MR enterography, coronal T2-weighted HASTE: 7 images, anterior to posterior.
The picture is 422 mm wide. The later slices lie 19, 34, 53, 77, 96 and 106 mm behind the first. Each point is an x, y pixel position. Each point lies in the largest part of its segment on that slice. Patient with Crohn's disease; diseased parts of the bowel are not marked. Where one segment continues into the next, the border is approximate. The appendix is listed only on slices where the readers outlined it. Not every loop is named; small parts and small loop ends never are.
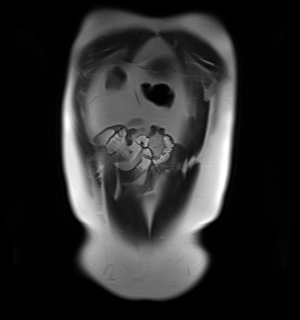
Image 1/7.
Stomach (161, 67), small intestine (145, 165), transverse colon (160, 94).
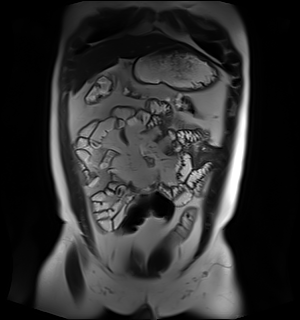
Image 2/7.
Stomach (183, 72), small intestine (188, 166), transverse colon (103, 86), sigmoid colon (160, 207).
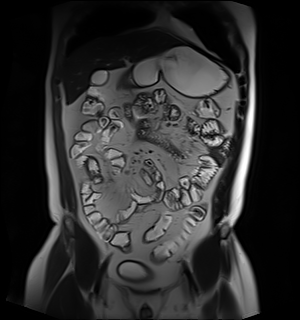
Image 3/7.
Stomach (188, 69), small intestine (210, 172), transverse colon (93, 104), sigmoid colon (197, 213).
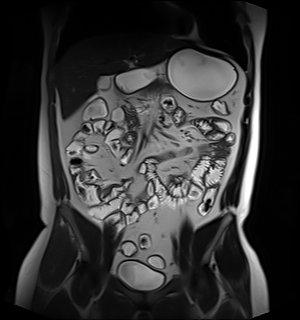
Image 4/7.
Stomach (202, 76), duodenum (116, 91), small intestine (154, 199), ascending colon (75, 167), transverse colon (97, 109), descending colon (211, 194), sigmoid colon (127, 248).
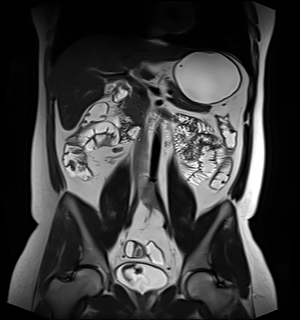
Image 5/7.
Stomach (206, 77), duodenum (134, 132), small intestine (195, 164), cecum (75, 169), ascending colon (72, 152), transverse colon (99, 108), descending colon (230, 136), sigmoid colon (132, 249).
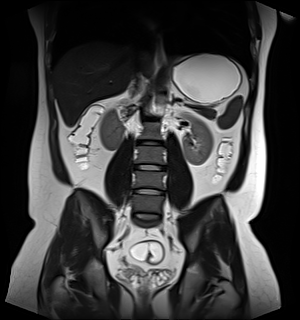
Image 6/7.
Stomach (206, 78), duodenum (123, 104), ascending colon (80, 138), transverse colon (100, 109), descending colon (225, 151), sigmoid colon (141, 251), rectum (156, 256).
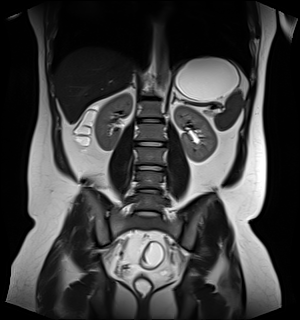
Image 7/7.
Stomach (207, 79), ascending colon (82, 131), sigmoid colon (151, 244), rectum (152, 258).
In order along the tract: stomach on images 1, 2, 3, 4, 5, 6 and 7; duodenum on images 4, 5 and 6; small intestine on images 1, 2, 3, 4 and 5; cecum on image 5; ascending colon on images 4, 5, 6 and 7; transverse colon on images 1, 2, 3, 4, 5 and 6; descending colon on images 4, 5 and 6; sigmoid colon on images 2, 3, 4, 5, 6 and 7; rectum on images 6 and 7.